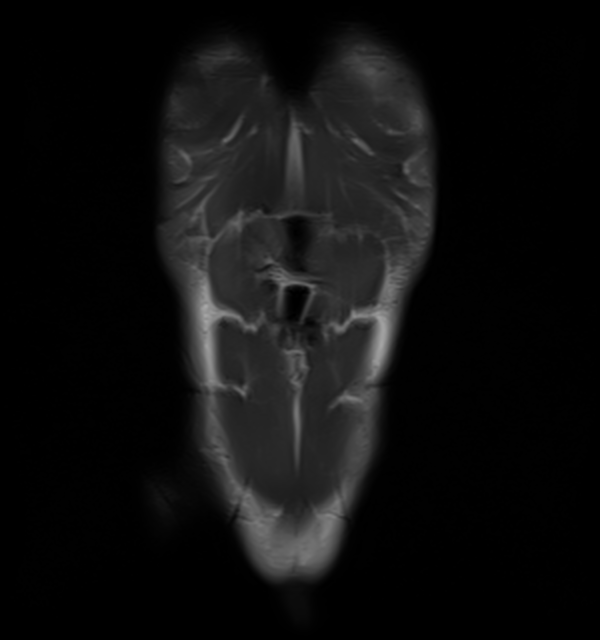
Bowel MRI (enterography), T2-weighted, coronal plane.
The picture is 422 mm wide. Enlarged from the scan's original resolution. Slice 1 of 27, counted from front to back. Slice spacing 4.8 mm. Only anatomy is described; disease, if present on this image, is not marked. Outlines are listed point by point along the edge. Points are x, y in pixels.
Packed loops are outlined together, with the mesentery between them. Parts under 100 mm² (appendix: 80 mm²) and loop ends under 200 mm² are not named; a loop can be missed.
This slice shows the stomach and the transverse colon on both sides of the midline.
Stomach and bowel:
- Stomach: outline (288, 216) (305, 216) (313, 222) (317, 253) (323, 262) (321, 273) (292, 273) (278, 259) (280, 246) (264, 231) (262, 222) (283, 220)
- Transverse colon: outline (266, 280) (273, 280) (277, 284) (278, 294) (288, 284) (307, 286) (309, 299) (305, 306) (306, 312) (314, 292) (318, 290) (325, 292) (328, 298) (347, 300) (349, 311) (339, 323) (329, 317) (322, 317) (317, 328) (317, 339) (306, 341) (296, 333) (293, 341) (286, 343) (280, 337) (280, 318) (268, 317) (263, 305) (251, 319) (244, 317) (242, 313) (248, 299) (248, 284) (263, 284)